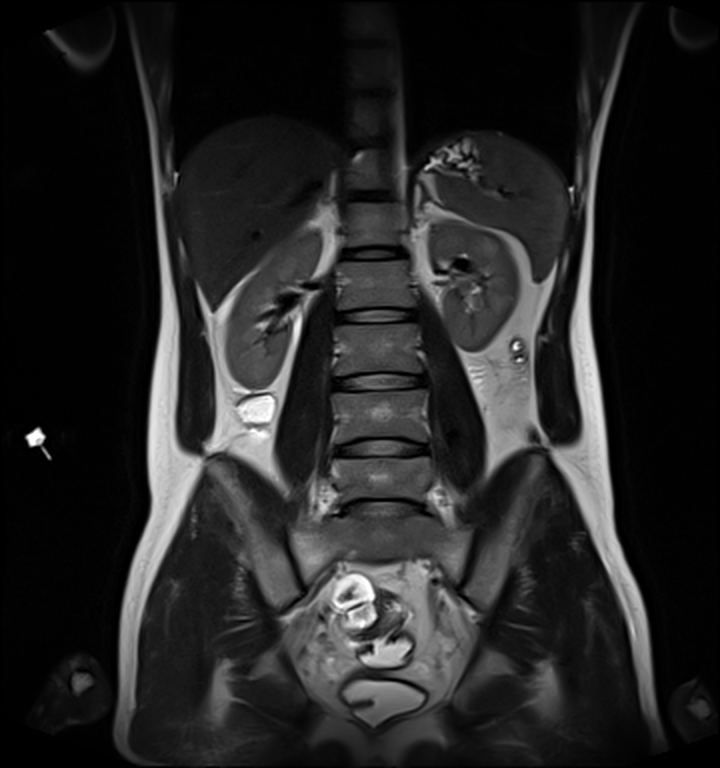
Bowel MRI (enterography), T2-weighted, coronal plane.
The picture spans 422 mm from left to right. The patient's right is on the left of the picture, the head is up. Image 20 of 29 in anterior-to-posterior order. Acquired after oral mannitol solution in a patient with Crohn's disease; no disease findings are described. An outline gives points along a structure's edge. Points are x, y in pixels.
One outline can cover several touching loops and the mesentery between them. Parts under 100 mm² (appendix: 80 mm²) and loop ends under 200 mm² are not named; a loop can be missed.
Seen on this image: the stomach on the patient's left, the jejunum/ileum, the ascending colon on the patient's right, the sigmoid colon and the rectum.
The stomach is seen at outline (464, 134) (471, 136) (481, 150) (483, 171) (477, 181) (424, 169) (434, 148).
The jejunum/ileum occupies outline (344, 572) (361, 572) (377, 588) (371, 600) (377, 629) (357, 641) (348, 637) (330, 609) (330, 582).
Ascending colon: outline (232, 386) (243, 386) (254, 392) (271, 392) (275, 396) (277, 409) (263, 437) (250, 433) (236, 417) (230, 401).
The sigmoid colon is seen at outline (378, 588) (393, 592) (411, 612) (401, 625) (378, 629) (378, 618) (372, 605).
The rectum occupies outline (390, 626) (407, 630) (415, 638) (415, 651) (407, 667) (390, 671) (389, 675) (423, 686) (429, 699) (421, 709) (372, 729) (358, 721) (338, 699) (338, 688) (362, 667) (356, 654) (366, 638).